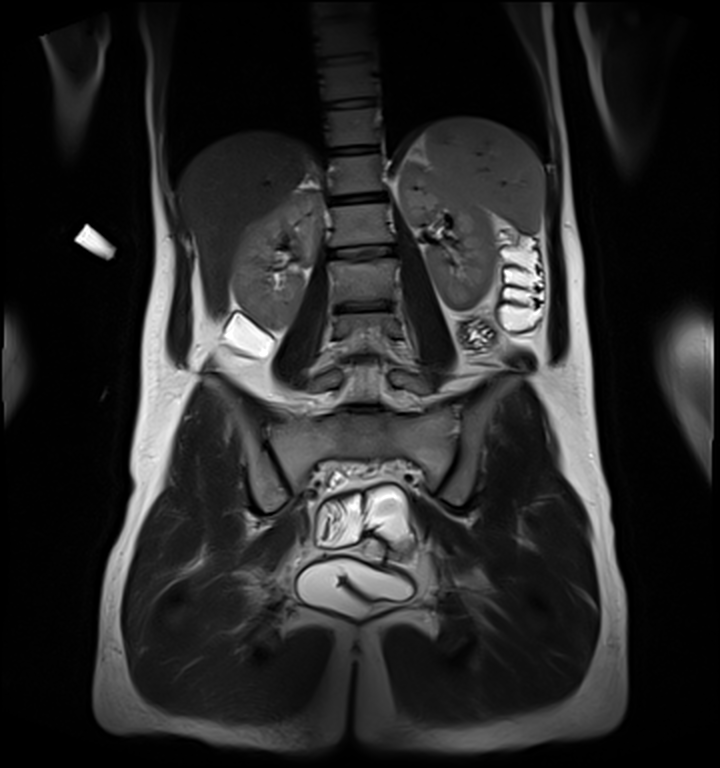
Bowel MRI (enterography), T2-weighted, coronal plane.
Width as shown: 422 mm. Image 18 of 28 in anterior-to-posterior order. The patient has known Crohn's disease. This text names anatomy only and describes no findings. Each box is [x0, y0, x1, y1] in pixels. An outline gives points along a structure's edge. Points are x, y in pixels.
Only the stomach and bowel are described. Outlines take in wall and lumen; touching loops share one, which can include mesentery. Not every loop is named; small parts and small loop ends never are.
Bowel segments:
- Small bowel: box [456, 316, 497, 355]
- Ascending colon: box [220, 306, 277, 363]
- Descending colon: box [494, 224, 545, 343]
- Sigmoid colon: box [312, 482, 417, 557]
- Rectum: box [294, 554, 417, 619]